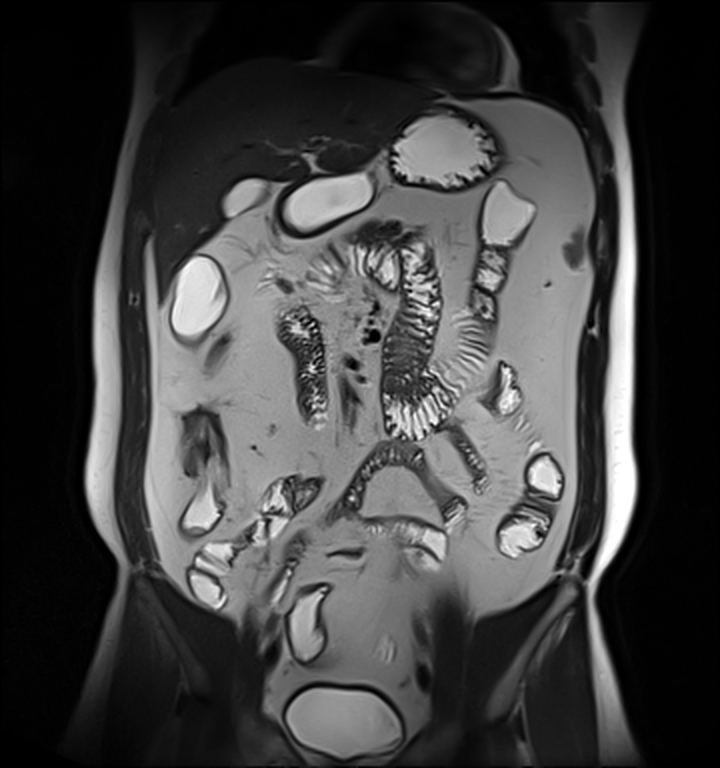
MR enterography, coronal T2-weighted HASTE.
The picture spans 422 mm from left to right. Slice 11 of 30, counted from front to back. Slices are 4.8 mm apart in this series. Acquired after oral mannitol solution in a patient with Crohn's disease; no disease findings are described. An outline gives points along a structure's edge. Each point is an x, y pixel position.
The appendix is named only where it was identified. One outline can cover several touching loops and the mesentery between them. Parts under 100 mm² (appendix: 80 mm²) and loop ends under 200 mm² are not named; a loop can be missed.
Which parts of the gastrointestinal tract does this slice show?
The slice passes through the stomach on both sides of the midline, the small intestine on both sides of the midline, the cecum to the right of the midline, the ascending colon to the right of the midline, the transverse colon to the left of the midline, the descending colon to the left of the midline and the sigmoid colon.
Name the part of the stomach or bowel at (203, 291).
Ascending colon.
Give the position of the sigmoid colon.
Outline (322, 580) (333, 584) (333, 591) (321, 604) (321, 619) (327, 630) (323, 659) (329, 663) (325, 667) (304, 667) (290, 653) (282, 614) (302, 586).
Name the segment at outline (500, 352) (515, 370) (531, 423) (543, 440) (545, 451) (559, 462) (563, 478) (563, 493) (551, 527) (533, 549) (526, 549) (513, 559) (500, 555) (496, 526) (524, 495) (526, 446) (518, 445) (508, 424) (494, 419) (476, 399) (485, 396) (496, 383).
Descending colon.
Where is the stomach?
Outline (352, 170) (373, 172) (377, 180) (375, 199) (365, 211) (307, 239) (288, 237) (278, 227) (274, 204) (288, 184) (312, 174); outline (440, 106) (457, 106) (477, 114) (491, 124) (505, 148) (505, 165) (467, 191) (442, 193) (400, 185) (386, 167) (388, 146) (398, 132) (418, 114).